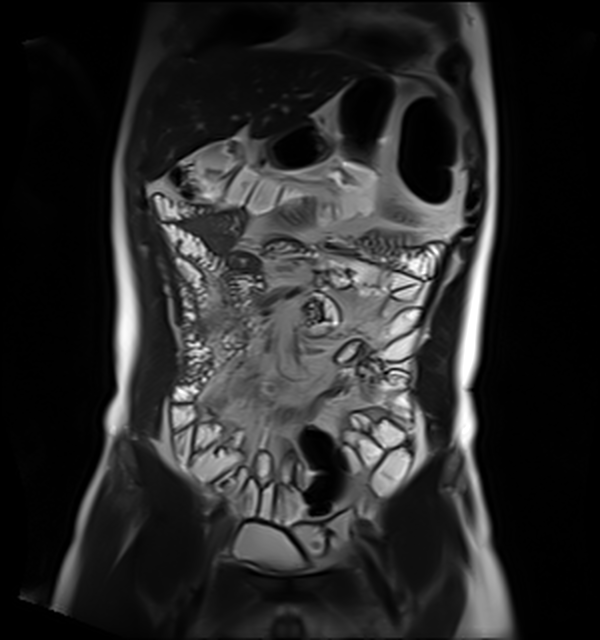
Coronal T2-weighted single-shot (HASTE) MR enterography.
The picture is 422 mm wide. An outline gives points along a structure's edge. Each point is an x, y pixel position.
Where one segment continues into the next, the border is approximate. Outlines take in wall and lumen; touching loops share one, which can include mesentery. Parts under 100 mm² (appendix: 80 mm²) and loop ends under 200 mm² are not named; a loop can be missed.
This slice shows the stomach, the small bowel on both sides of the midline, the transverse colon on both sides of the midline, the descending colon on the patient's left and the sigmoid colon.
The stomach lies at outline 306,118 311,118 321,133 333,142 333,153 325,161 303,169 286,171 272,167 266,157 266,142.
The small bowel lies in 6 separate regions: outline 156,192 167,194 174,202 209,206 216,212 239,208 249,216 243,233 235,242 235,249 251,252 261,260 267,293 273,301 265,323 249,340 245,353 241,357 232,357 215,372 201,390 197,405 200,410 211,410 215,419 226,428 235,426 245,432 243,449 248,466 256,450 263,446 271,452 277,468 280,455 278,436 289,440 303,460 305,483 301,482 299,493 311,517 306,513 287,527 244,519 221,495 182,471 174,459 168,402 182,367 180,300 176,293 178,276 174,269 174,250 150,203, not counting the area inside outline 206,274 219,280 223,303 231,310 231,323 217,336 217,345 225,352 225,361 221,365 212,361 214,356 210,349 210,334 200,321 200,312 206,307 210,297; outline 274,236 295,238 306,246 315,248 317,253 311,257 300,257 295,253 264,253 262,244; outline 340,382 345,382 347,387 339,395 332,395 323,406 323,413 315,419 293,423 276,423 270,419 270,414 280,406 293,406 296,410 307,408 320,394 328,388 335,388; outline 306,194 313,194 319,200 317,223 303,231 294,231 280,225 276,221 278,206; outline 372,228 407,232 414,244 441,240 445,242 445,253 427,294 421,335 413,352 409,387 415,425 375,469 354,473 348,458 342,453 340,430 346,423 348,412 367,408 370,404 362,395 358,382 340,373 332,356 352,338 361,338 372,348 384,345 384,320 380,317 382,298 362,295 355,289 328,287 325,290 327,295 341,310 341,323 327,331 306,327 302,306 320,287 324,272 345,264 348,248; outline 384,204 401,204 406,208 411,208 417,214 419,221 417,223 388,221 382,213.
The transverse colon lies in 2 separate regions: outline 216,140 239,140 247,150 250,168 266,178 299,180 305,188 305,195 284,201 275,211 263,215 252,215 223,201 211,205 182,201 168,181 170,168 187,160 196,148; outline 368,72 387,76 395,86 387,123 373,156 373,167 379,174 375,209 371,215 358,213 351,219 332,219 322,225 320,202 336,201 328,174 344,161 344,136 338,119 340,98.
The descending colon lies in 2 separate regions: outline 410,432 417,436 415,457 411,463 402,463 393,455 388,454 397,448 410,435; outline 426,94 445,96 457,118 457,161 451,168 453,193 445,203 435,205 424,205 404,187 396,163 400,116 410,100.
The sigmoid colon lies at outline 306,424 325,428 349,462 347,491 331,508 330,516 353,504 366,491 368,472 375,470 386,456 393,456 402,464 411,464 399,487 385,498 375,515 365,521 355,520 351,541 343,547 330,549 323,557 306,555 286,529 298,520 319,522 326,519 312,517 308,513 308,504 302,499 302,492 316,473 308,467 304,454 298,449 298,430.